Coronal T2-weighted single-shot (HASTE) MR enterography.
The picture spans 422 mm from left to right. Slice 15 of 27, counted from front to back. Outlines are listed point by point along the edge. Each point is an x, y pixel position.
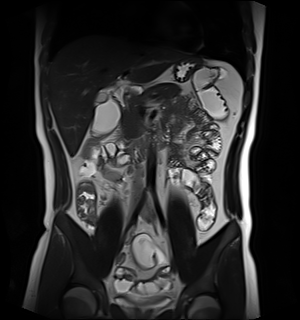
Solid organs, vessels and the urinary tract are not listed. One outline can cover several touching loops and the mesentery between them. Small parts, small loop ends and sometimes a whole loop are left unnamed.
This slice shows the stomach on the left side, the duodenum on both sides, the small intestine (jejunum and ileum) on both sides, the cecum on the right side, the ascending colon on the right side, the transverse colon on both sides, the descending colon on the left side and the sigmoid colon.
Gastrointestinal tract on this slice:
- Stomach: outline 188,57 199,58 202,61 202,65 186,81 179,82 174,78 173,67 177,61
- Duodenum: outline 130,84 141,85 143,87 143,92 140,95 133,96 128,101 126,106 122,107 119,101 113,96 113,93 119,86 127,86; outline 134,142 140,143 142,147 145,148 145,150 143,152 144,158 139,162 136,162 134,160 130,152 130,148; outline 162,104 170,105 171,112 169,116 169,122 171,127 168,141 163,147 158,149 154,146 152,141 147,139 146,137 150,133 161,128 160,120 162,116
- Small intestine (jejunum and ileum): outline 118,139 123,139 127,143 126,150 130,154 132,162 119,167 113,166 107,162 104,167 112,171 118,178 122,177 122,181 118,182 107,179 100,171 97,171 93,176 87,178 79,174 79,169 85,157 89,154 91,147 103,145 107,142 114,142; outline 90,217 93,217 96,220 94,225 95,228 92,234 90,234 84,226 85,222; outline 123,253 125,255 125,258 120,265 132,269 135,272 137,281 149,279 159,268 170,266 171,270 169,277 172,284 171,288 167,291 163,291 138,300 134,300 127,293 117,293 113,287 114,271 117,266 116,264; outline 185,95 192,97 199,107 202,108 206,114 219,126 218,130 221,137 221,150 217,156 212,158 216,161 216,167 209,173 211,183 209,183 203,177 201,178 199,173 194,168 194,166 201,159 194,161 189,156 189,149 192,146 201,146 204,142 201,139 192,138 187,140 185,138 186,133 192,127 190,124 187,124 173,138 174,142 182,146 182,158 186,166 176,166 168,169 168,144 171,140 171,123 174,116 172,112 173,99
- Cecum: outline 77,193 80,194 81,196 83,194 86,197 88,196 91,200 94,201 95,214 94,216 88,217 86,221 81,220 77,215
- Ascending colon: outline 83,181 92,182 96,193 95,200 91,199 88,195 86,196 83,193 81,195 80,193 76,193 79,183; outline 89,128 90,132 96,136 103,136 111,132 112,132 108,136 100,140 98,142 90,144 88,146 89,149 88,154 86,156 84,156 83,155 84,148 87,143 87,140 91,136 89,132
- Transverse colon: outline 108,100 115,101 120,106 121,117 119,123 113,131 106,134 93,134 89,127 93,108 98,103; outline 202,66 217,66 225,68 227,70 227,75 224,79 216,81 209,90 198,97 193,89 191,79 192,75
- Descending colon: outline 199,213 206,223 213,223 209,229 200,230 197,227 197,218 199,216; outline 214,85 226,101 229,110 227,118 222,121 211,118 203,109 198,99 200,96 209,91
- Sigmoid colon: outline 143,232 147,233 163,251 167,261 165,264 157,265 150,269 144,270 134,262 130,251 130,243 136,234; outline 176,167 192,168 200,179 211,184 211,188 215,196 215,205 217,208 217,215 213,222 205,221 200,213 201,200 189,188 182,183 177,185 173,184 167,178 167,171